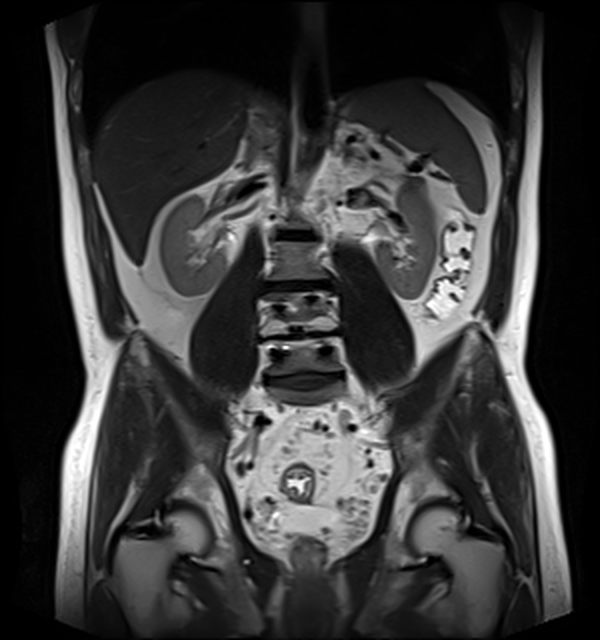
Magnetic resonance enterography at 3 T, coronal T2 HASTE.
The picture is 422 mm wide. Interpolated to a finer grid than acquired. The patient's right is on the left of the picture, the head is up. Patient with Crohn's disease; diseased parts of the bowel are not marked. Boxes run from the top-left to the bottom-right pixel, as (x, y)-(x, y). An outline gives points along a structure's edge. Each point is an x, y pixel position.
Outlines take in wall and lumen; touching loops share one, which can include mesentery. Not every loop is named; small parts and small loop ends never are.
The slice passes through the descending colon on the patient's left, the sigmoid colon and the rectum.
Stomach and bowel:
- Descending colon: outline (450, 208) (461, 210) (475, 226) (477, 235) (471, 252) (465, 297) (447, 319) (432, 321) (424, 317) (424, 300) (430, 295) (434, 280) (444, 275) (440, 265) (440, 234)
- Sigmoid colon: box (280, 462)-(315, 505)
- Rectum: box (288, 532)-(329, 577)